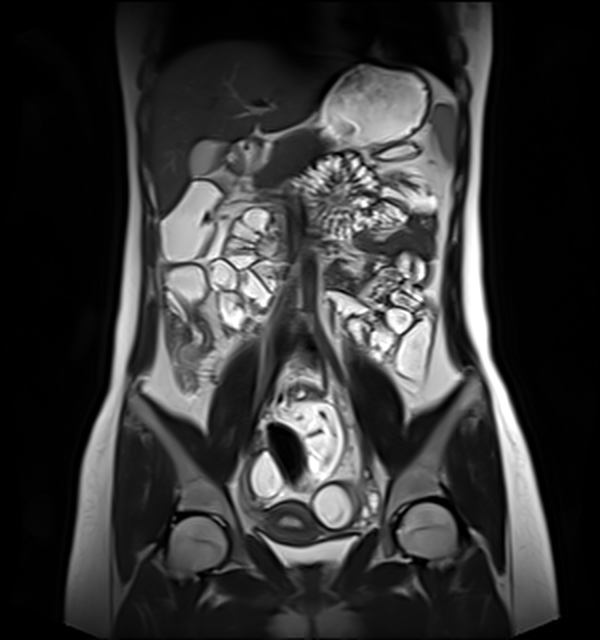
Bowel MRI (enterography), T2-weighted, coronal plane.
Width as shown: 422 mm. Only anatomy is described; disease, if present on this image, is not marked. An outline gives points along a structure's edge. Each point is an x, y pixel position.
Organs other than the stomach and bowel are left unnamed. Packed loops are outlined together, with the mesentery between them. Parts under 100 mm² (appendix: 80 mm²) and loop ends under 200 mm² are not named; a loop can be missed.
Bowel segments:
- Stomach: outline 238,136 255,136 259,140 257,163 251,171 242,171 238,167 238,148 234,145; outline 362,62 415,70 429,82 431,105 425,123 407,139 398,139 381,147 360,147 347,141 326,139 316,131 322,96 340,74
- Duodenum: outline 232,142 237,148 235,161 239,168 233,173 224,169 222,161 222,152; outline 262,140 269,146 269,159 265,162 263,167 260,165 257,171 252,171 258,163 258,154 260,153
- Small intestine: outline 192,322 203,322 211,328 211,343 199,360 199,387 182,393 172,377 172,366 190,333 186,324; outline 250,206 271,210 279,222 279,285 271,305 255,318 249,331 224,333 216,296 208,281 208,264 224,253 232,220; outline 258,432 263,434 261,447 271,452 283,482 283,493 274,497 267,505 252,495 248,485 248,470 254,457 254,442; outline 304,368 323,376 327,393 333,398 347,432 347,445 341,461 323,481 316,481 308,469 308,452 300,434 272,413 278,398 300,383 298,372; outline 342,150 357,150 363,161 375,168 375,177 381,184 375,190 378,198 397,200 414,216 433,212 431,215 437,220 433,232 433,257 429,260 431,281 425,288 425,303 417,306 413,319 383,363 370,359 368,350 344,333 342,318 332,309 322,285 322,276 332,264 343,262 345,269 357,276 370,256 348,255 330,245 320,233 312,210 290,185 292,178 318,158, not counting the area inside outline 328,196 335,196 336,198 343,200 345,203 338,203 335,207 328,207 324,201 and outline 372,280 377,280 377,283 367,294 367,299 362,299 360,297 362,290 366,287 366,284
- Appendix: outline 218,356 223,358 223,369 221,370 219,381 216,383 212,379 212,370 214,369 214,362
- Cecum: outline 166,308 181,314 189,328 185,343 175,357 168,355 166,347
- Ascending colon: outline 192,178 221,178 229,186 229,195 209,218 217,224 209,253 193,260 207,270 209,295 199,308 205,323 186,323 181,313 166,307 162,303 160,281 164,263 164,256 158,249 160,222 166,212 182,199
- Transverse colon: outline 408,176 419,176 429,184 435,198 435,207 429,213 412,211 397,199 382,197 378,193 378,188 393,186 398,180 405,180
- Descending colon: outline 398,140 417,142 421,146 421,153 411,161 374,161 370,157 374,150 381,150; outline 422,304 435,306 437,327 427,377 415,393 410,393 394,369 394,350 398,338
- Sigmoid colon: outline 272,420 287,424 299,434 303,442 309,462 307,469 313,476 311,485 303,491 292,489 282,479 276,458 264,441 262,430; outline 330,480 345,482 355,504 353,517 343,527 326,525 316,515 310,503 314,488